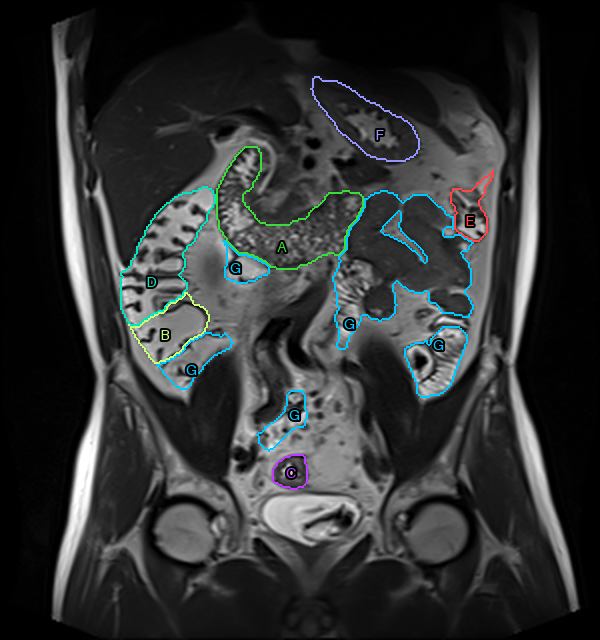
Coronal T2-weighted single-shot (HASTE) MR enterography, with lettered outlines.
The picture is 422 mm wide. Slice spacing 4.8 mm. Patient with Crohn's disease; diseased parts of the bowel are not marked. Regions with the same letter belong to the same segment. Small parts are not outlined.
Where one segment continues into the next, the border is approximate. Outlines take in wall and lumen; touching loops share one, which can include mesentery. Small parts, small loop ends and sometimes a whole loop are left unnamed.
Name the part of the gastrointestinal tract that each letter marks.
A: duodenum
B: cecum
C: sigmoid colon
D: ascending colon
E: descending colon
F: stomach
G: jejunum/ileum